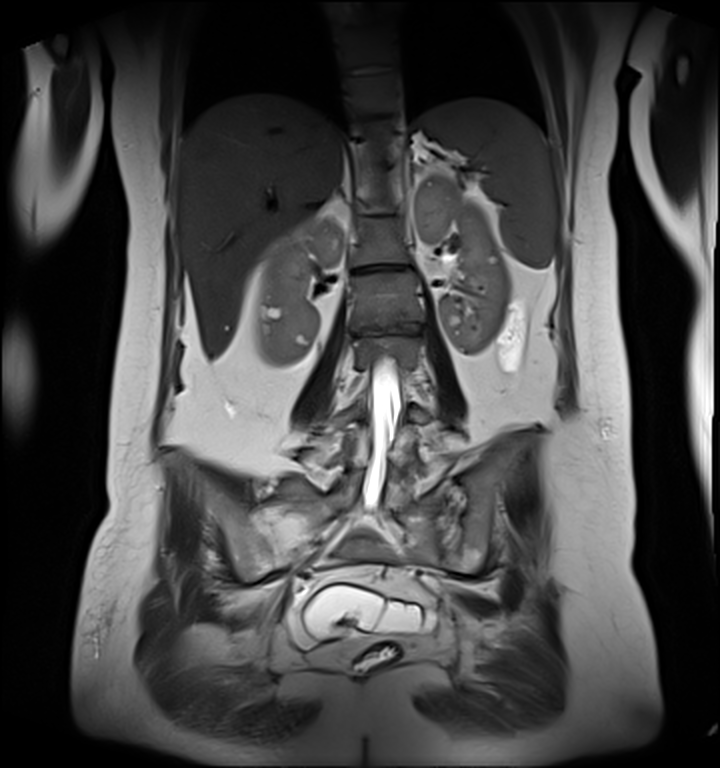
Bowel MRI (enterography), T2-weighted, coronal plane.
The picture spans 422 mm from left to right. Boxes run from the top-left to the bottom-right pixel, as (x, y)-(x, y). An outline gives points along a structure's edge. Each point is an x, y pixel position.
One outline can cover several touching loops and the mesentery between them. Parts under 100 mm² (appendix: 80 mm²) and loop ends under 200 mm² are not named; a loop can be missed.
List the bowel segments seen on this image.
The slice passes through the stomach on the left side, the descending colon on the left side, the sigmoid colon and the rectum.
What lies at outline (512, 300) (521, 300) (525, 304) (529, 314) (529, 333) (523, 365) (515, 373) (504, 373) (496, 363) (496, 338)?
Descending colon.
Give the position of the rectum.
Box (302, 582)-(349, 643); outline (384, 640) (399, 644) (403, 655) (393, 663) (363, 673) (352, 671) (350, 666) (356, 656).
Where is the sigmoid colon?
Box (342, 582)-(437, 635).
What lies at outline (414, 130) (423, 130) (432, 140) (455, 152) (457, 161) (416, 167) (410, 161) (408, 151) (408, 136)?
Stomach.